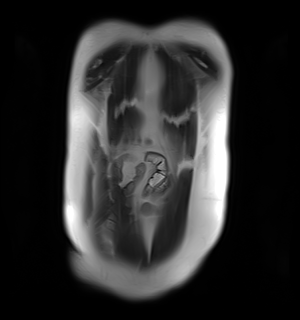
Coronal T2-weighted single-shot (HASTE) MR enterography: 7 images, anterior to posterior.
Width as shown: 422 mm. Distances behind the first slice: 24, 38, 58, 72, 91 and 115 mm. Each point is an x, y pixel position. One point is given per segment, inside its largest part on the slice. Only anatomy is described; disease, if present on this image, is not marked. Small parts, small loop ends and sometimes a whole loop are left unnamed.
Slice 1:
Jejunum/ileum (142, 169).
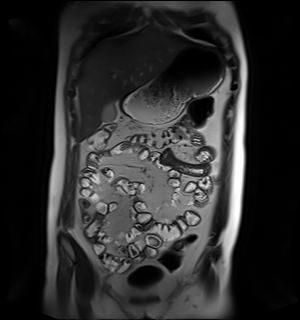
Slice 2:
Stomach (196, 70), jejunum/ileum (191, 186), transverse colon (198, 110), sigmoid colon (171, 258).
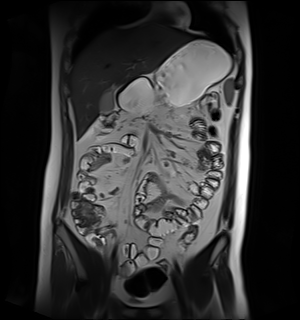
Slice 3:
Stomach (185, 77), jejunum/ileum (214, 149), cecum (86, 221), ascending colon (76, 200), transverse colon (109, 121), descending colon (214, 111), sigmoid colon (149, 280).
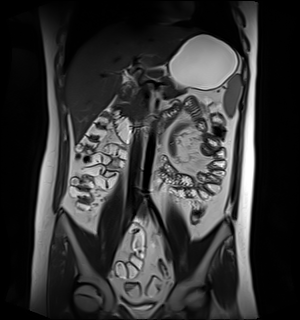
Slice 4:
Stomach (203, 62), duodenum (125, 129), jejunum/ileum (221, 164), cecum (81, 205), ascending colon (87, 146), descending colon (219, 130), sigmoid colon (153, 287).
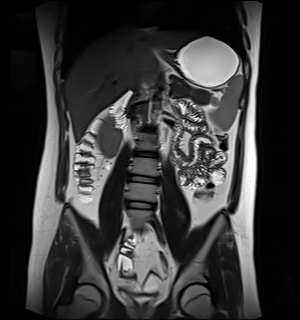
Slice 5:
Stomach (207, 62), duodenum (117, 111), jejunum/ileum (214, 175), ascending colon (84, 160), descending colon (209, 194), sigmoid colon (152, 282).
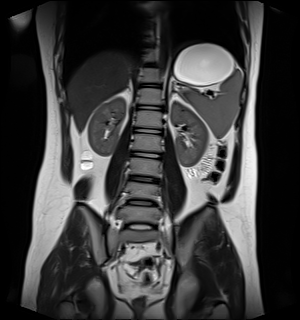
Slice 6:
Stomach (205, 64), jejunum/ileum (205, 166), ascending colon (86, 163), descending colon (214, 176), sigmoid colon (152, 263), rectum (139, 303).
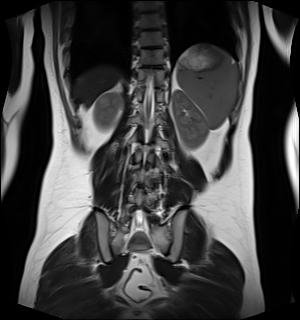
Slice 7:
Stomach (189, 58), rectum (136, 288).
Course from stomach to rectum: stomach (slices 2, 3, 4, 5, 6 and 7); duodenum (slices 4 and 5); jejunum/ileum (slices 1, 2, 3, 4, 5 and 6); cecum (slices 3 and 4); ascending colon (slices 3, 4, 5 and 6); transverse colon (slices 2 and 3); descending colon (slices 3, 4, 5 and 6); sigmoid colon (slices 2, 3, 4, 5 and 6); rectum (slices 6 and 7).